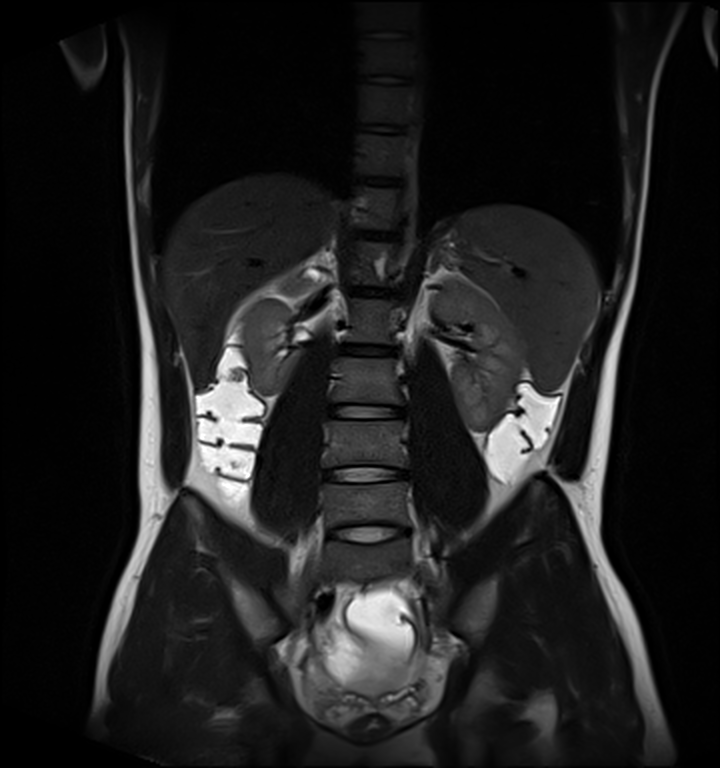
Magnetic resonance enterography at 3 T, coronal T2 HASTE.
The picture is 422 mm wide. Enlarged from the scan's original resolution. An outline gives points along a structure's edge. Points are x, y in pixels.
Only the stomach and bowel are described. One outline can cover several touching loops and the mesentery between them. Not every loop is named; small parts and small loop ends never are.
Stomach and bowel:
- Ascending colon: outline 230,334 237,334 239,349 249,364 253,391 267,404 249,489 239,501 228,499 216,478 202,467 192,407 194,392 205,388 212,379 214,364
- Descending colon: outline 520,380 529,380 542,394 559,392 561,407 545,447 531,454 511,483 498,483 486,469 482,444 494,422 514,407 514,386
- Sigmoid colon: outline 382,586 399,588 413,604 417,645 411,657 376,653 344,627 342,608 348,598 354,592
- Rectum: outline 366,712 385,714 391,720 391,729 373,745 352,743 346,735 346,726